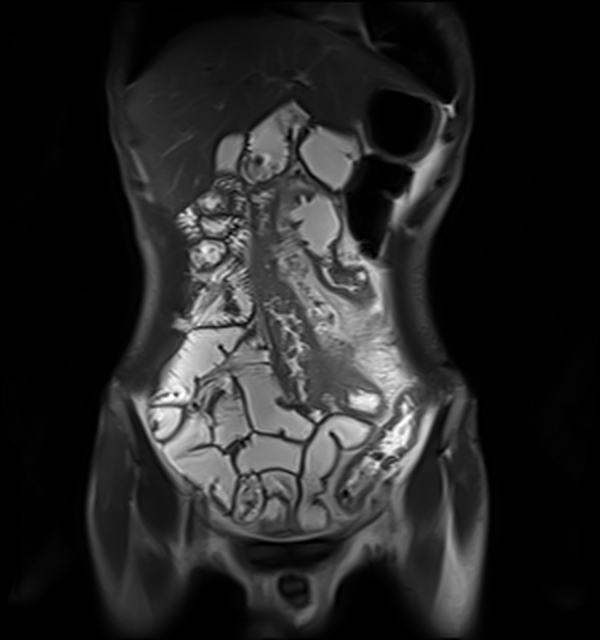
MR enterography, coronal T2-weighted HASTE.
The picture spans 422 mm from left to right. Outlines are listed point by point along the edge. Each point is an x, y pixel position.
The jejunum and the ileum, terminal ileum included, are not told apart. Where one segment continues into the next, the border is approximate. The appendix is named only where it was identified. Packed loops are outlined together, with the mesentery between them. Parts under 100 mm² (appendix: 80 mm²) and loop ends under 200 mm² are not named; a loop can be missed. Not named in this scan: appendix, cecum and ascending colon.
Seen on this image: the stomach on both sides of the midline, the small intestine (jejunum and ileum) on both sides of the midline, the transverse colon and the sigmoid colon on the patient's left.
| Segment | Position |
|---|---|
| stomach | outline (374, 90) (413, 90) (429, 96) (437, 104) (441, 112) (441, 129) (431, 151) (423, 159) (399, 167) (382, 167) (358, 157) (345, 176) (339, 195) (330, 193) (306, 173) (296, 159) (293, 145) (289, 167) (279, 177) (252, 183) (238, 175) (242, 136) (246, 128) (278, 102) (297, 98) (318, 122) (349, 128) (354, 110) |
| small intestine (jejunum and ileum) | outline (236, 168) (242, 180) (257, 186) (249, 196) (257, 234) (251, 285) (267, 334) (271, 359) (295, 388) (299, 409) (310, 418) (322, 414) (333, 416) (342, 409) (346, 390) (363, 394) (372, 384) (381, 390) (387, 404) (387, 411) (375, 429) (367, 419) (353, 415) (349, 418) (343, 436) (345, 451) (341, 452) (339, 463) (321, 496) (329, 510) (329, 525) (315, 533) (266, 533) (255, 523) (238, 523) (224, 515) (209, 495) (186, 481) (166, 461) (146, 419) (148, 398) (158, 387) (164, 364) (172, 353) (172, 328) (188, 305) (190, 272) (184, 242) (174, 227) (174, 216) (208, 187) (214, 174) (227, 174), minus the area inside outline (226, 362) (229, 362) (231, 364) (231, 367) (228, 367) (227, 369) (220, 369); outline (378, 348) (389, 350) (393, 364) (381, 377) (372, 375) (360, 363) (368, 352) |
| transverse colon | outline (358, 158) (382, 168) (407, 166) (411, 172) (409, 183) (399, 192) (389, 210) (379, 255) (373, 261) (360, 259) (345, 231) (337, 246) (339, 261) (346, 268) (363, 266) (369, 272) (373, 288) (371, 301) (356, 305) (326, 287) (318, 279) (310, 256) (286, 221) (282, 208) (275, 212) (275, 225) (283, 236) (283, 241) (273, 250) (279, 275) (299, 298) (310, 324) (327, 322) (327, 339) (322, 339) (321, 345) (328, 352) (335, 352) (340, 346) (351, 346) (353, 365) (359, 368) (361, 364) (367, 368) (371, 373) (365, 369) (361, 371) (373, 382) (363, 393) (346, 389) (341, 398) (343, 405) (337, 413) (310, 417) (298, 405) (296, 388) (274, 363) (268, 334) (260, 317) (252, 285) (258, 234) (250, 196) (258, 189) (256, 184) (277, 178) (273, 183) (279, 188) (282, 200) (290, 186) (302, 184) (309, 184) (337, 200) (346, 176) |
| sigmoid colon | outline (412, 386) (421, 388) (425, 409) (407, 453) (393, 469) (386, 471) (371, 486) (365, 503) (359, 509) (342, 509) (334, 499) (334, 490) (342, 472) (354, 458) (361, 456) (380, 439) (386, 424) (392, 421) (400, 396) |